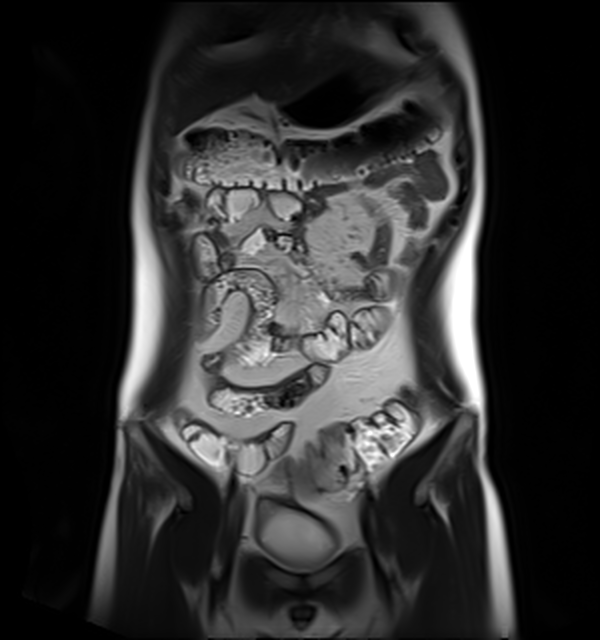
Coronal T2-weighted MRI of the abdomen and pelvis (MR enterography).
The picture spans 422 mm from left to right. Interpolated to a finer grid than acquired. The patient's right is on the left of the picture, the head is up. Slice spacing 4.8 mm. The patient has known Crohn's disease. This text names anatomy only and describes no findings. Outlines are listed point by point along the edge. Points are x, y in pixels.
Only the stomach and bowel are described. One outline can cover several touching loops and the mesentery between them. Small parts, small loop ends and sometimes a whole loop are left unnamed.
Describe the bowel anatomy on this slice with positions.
The slice passes through the stomach, the small intestine on both sides of the midline, the transverse colon on both sides of the midline and the sigmoid colon.
The stomach occupies outline 360,56 369,56 395,72 393,83 367,113 337,129 302,129 292,125 280,113 278,106 282,102 307,90 326,70.
The small intestine appears in 3 parts: outline 424,150 433,150 437,154 445,178 445,191 439,199 425,202 427,219 421,229 408,227 408,214 388,191 403,177 396,177 375,189 368,187 353,192 365,192 368,198 377,200 389,216 393,239 387,250 389,257 385,267 399,270 405,278 403,291 393,300 395,311 391,323 381,339 371,349 354,349 341,361 332,363 327,381 289,411 274,411 270,407 251,417 236,417 210,407 206,401 208,374 202,369 200,358 229,346 244,335 250,317 250,302 241,291 230,293 221,308 219,327 205,339 198,337 198,324 202,319 200,294 204,284 194,271 192,236 204,226 178,225 180,222 172,211 172,204 180,201 182,190 189,188 202,204 208,190 214,186 303,194 320,186 343,186 350,180 363,180 370,172 386,166 409,164, not counting the area inside outline 340,192 351,192 349,197 361,204 365,213 375,220 369,251 350,251 347,254 360,268 369,271 361,285 336,287 322,283 315,292 315,299 322,304 356,300 375,303 358,307 351,315 346,315 341,309 332,309 325,316 321,329 308,331 299,337 284,333 282,324 274,321 278,303 278,288 274,280 257,267 236,267 236,254 222,231 222,224 237,222 265,200 269,211 280,222 285,222 287,229 280,231 271,225 258,225 237,244 237,249 246,256 255,256 268,244 273,244 291,260 297,277 307,280 316,270 308,257 310,250 304,237 304,224 321,216 328,207 328,198 and outline 294,348 304,358 311,360 311,363 307,369 300,369 275,385 246,387 232,383 222,375 222,368 226,364 259,368 267,366 278,354 285,354; outline 180,408 187,410 192,418 203,420 232,442 245,442 269,430 278,422 293,422 295,431 285,453 272,459 261,473 253,477 240,477 231,465 216,469 190,451 172,419 174,412; outline 406,234 411,234 419,242 421,257 415,265 394,265 392,262 400,257 402,246 406,247.
Transverse colon: outline 404,100 417,100 431,106 443,124 441,137 418,151 407,163 386,165 345,183 320,185 309,191 200,185 180,177 174,167 182,151 180,136 192,126 247,130 269,138 274,144 286,138 331,138 378,116 397,112.
Sigmoid colon: outline 402,386 419,396 419,405 413,409 421,418 421,429 399,455 384,459 373,467 360,463 343,489 315,497 302,497 289,485 276,485 266,479 274,473 274,466 286,458 293,458 296,464 305,460 308,444 319,448 320,430 371,416 382,409 386,400 399,400 398,392.